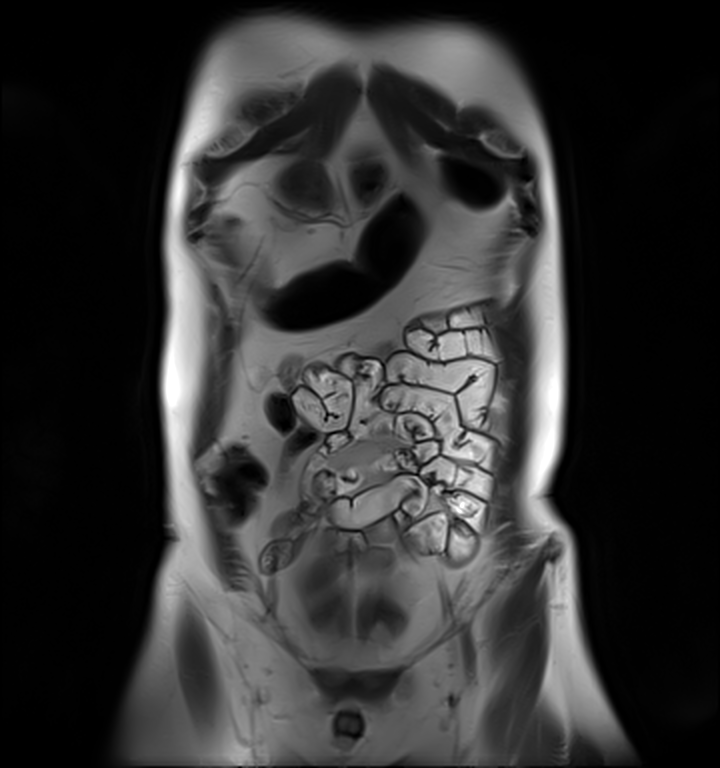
Magnetic resonance enterography at 3 T, coronal T2 HASTE.
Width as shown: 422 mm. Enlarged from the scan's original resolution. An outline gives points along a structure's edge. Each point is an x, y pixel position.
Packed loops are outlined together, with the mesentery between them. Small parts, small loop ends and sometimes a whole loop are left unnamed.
The slice passes through the stomach, the small intestine on both sides of the midline, the cecum on the patient's right and the transverse colon on both sides of the midline.
Stomach, 2 separate parts: outline 304,160 319,162 331,182 331,197 321,207 302,205 288,197 278,185 278,178 284,170 295,168; outline 362,164 377,164 387,174 385,187 373,199 360,197 352,187 352,174.
The small intestine occupies outline 480,300 493,302 489,329 499,348 497,385 485,430 499,442 499,449 493,468 495,487 489,500 489,515 473,559 463,565 450,565 441,555 422,555 398,539 391,544 391,563 385,569 370,569 359,559 342,565 318,531 305,540 291,565 264,575 258,569 258,556 270,541 272,522 298,507 302,494 310,487 310,474 304,466 318,447 314,443 302,451 287,473 278,471 288,436 268,423 264,400 272,392 284,391 276,375 280,362 286,356 297,356 304,364 316,360 331,364 344,352 385,360 394,350 404,347 402,330 412,318 426,312 447,312, minus the area inside outline 384,422 398,438 407,442 405,447 380,453 367,465 348,465 337,471 326,467 328,456 354,440 369,436 and outline 430,494 435,494 438,498 441,498 449,513 445,511 430,511 428,513 426,508 428,507.
The cecum occupies outline 228,444 247,444 267,470 267,485 259,490 259,505 239,527 232,527 224,517 226,510 218,501 212,481 212,472 222,465 220,452.
The transverse colon lies in 2 separate regions: outline 398,192 415,200 429,231 417,259 389,293 351,319 305,333 274,331 258,319 254,298 260,290 279,288 292,276 332,260 351,260 366,222; outline 448,154 459,154 485,166 505,190 501,203 489,211 472,211 450,197 438,177 438,160.